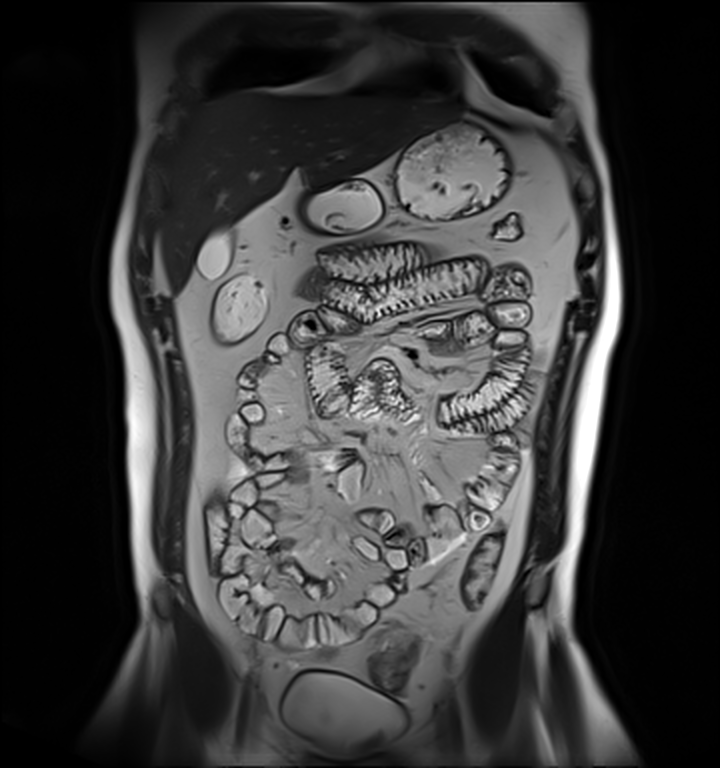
Bowel MRI (enterography), T2-weighted, coronal plane.
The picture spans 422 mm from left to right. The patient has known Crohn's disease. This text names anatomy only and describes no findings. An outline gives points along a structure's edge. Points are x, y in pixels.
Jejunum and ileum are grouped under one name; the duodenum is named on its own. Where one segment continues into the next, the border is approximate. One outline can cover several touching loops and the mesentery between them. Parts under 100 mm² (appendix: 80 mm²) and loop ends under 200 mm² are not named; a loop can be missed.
The slice passes through the stomach on both sides, the small intestine on both sides, the transverse colon on both sides, the descending colon on the left side and the sigmoid colon.
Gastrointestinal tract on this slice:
- Stomach: outline 352,178 363,178 381,192 385,202 383,221 349,235 310,233 296,215 302,194 334,180; outline 464,118 489,130 505,148 511,164 507,193 495,205 467,217 424,221 410,215 390,189 394,162 416,134
- Small intestine: outline 398,240 421,240 433,252 436,262 460,254 483,254 492,268 515,262 529,272 531,293 527,301 533,308 533,317 525,331 531,336 535,357 523,379 537,388 537,393 525,417 513,426 521,467 507,499 491,514 489,525 479,531 470,529 467,533 473,541 457,553 446,555 435,569 420,567 410,571 407,593 398,595 389,607 379,608 377,625 368,629 357,645 332,647 321,637 313,649 301,643 295,649 283,643 272,645 261,635 240,631 238,620 226,617 218,599 218,578 212,577 206,567 204,506 212,498 225,504 234,487 228,483 232,448 226,441 224,426 228,416 242,409 236,399 236,376 244,364 268,351 270,336 285,332 292,316 322,305 323,297 294,295 300,276 320,265 316,263 318,248 340,242 391,244, minus the area inside outline 456,298 477,300 485,304 485,309 428,319 416,325 413,333 425,340 427,351 436,356 459,356 466,348 488,340 492,348 501,352 489,356 493,371 488,371 471,393 442,395 435,406 438,428 447,428 450,436 487,438 493,446 485,456 477,481 463,484 463,497 456,503 423,471 415,474 415,483 427,500 421,509 433,532 425,539 419,533 414,535 407,523 394,529 394,514 381,505 362,505 353,514 355,525 383,534 381,539 387,549 382,551 379,543 361,535 354,537 351,545 366,562 385,562 393,570 391,575 372,583 367,597 346,607 343,617 325,609 308,613 303,619 295,613 290,615 285,605 274,605 268,586 256,579 256,564 248,550 259,548 268,556 292,551 292,540 278,537 274,531 280,506 273,499 264,499 262,490 281,484 284,478 290,484 303,484 310,474 301,451 288,449 268,455 250,443 250,424 259,424 266,417 266,408 256,395 256,380 292,348 303,348 305,373 301,385 307,390 309,407 322,420 351,416 377,422 385,414 415,426 422,419 420,408 400,389 402,376 393,359 374,355 355,374 355,381 350,381 350,372 344,365 344,344 324,338 330,332 353,332 362,324 381,320 388,312 415,312; outline 290,554 310,576 333,580 337,586 335,595 323,601 310,599 302,595 300,588 290,583 287,577 278,575 278,564; outline 342,446 355,448 365,462 365,475 359,478 359,497 353,503 336,491 338,474 328,471 317,457 310,455 314,450 339,450
- Transverse colon: outline 234,272 265,280 269,284 269,303 255,333 233,347 224,347 210,335 208,310 214,290; outline 508,212 519,212 523,216 523,235 517,241 492,241 486,232
- Descending colon: outline 498,516 507,522 507,541 501,559 490,563 475,555 468,557 478,536 489,530
- Sigmoid colon: outline 398,626 409,626 421,634 419,659 407,680 405,695 382,691 368,679 366,671 368,654 388,630; outline 474,556 490,564 499,563 485,601 479,611 472,613 460,599 458,580 466,567 466,560